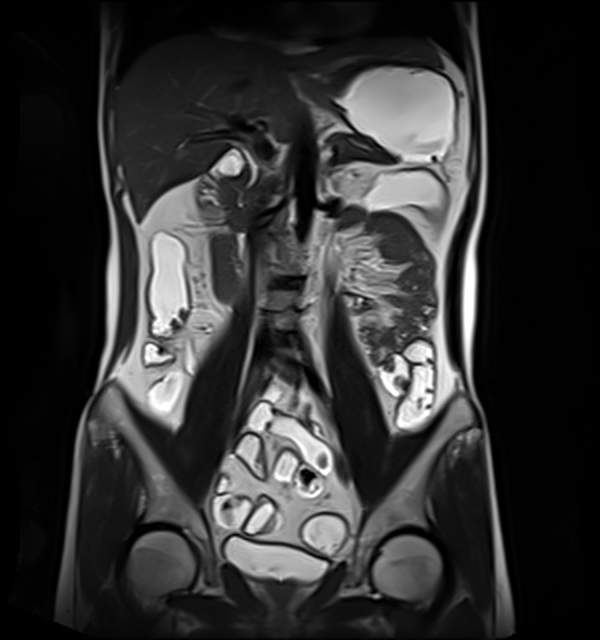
Coronal T2-weighted single-shot (HASTE) MR enterography.
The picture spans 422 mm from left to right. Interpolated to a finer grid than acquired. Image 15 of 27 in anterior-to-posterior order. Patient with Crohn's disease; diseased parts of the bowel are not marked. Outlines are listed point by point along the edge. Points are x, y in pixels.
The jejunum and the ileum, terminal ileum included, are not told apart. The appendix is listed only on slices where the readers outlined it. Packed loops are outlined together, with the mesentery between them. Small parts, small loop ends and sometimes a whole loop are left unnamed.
The stomach occupies outline (376, 64) (427, 66) (451, 78) (459, 96) (457, 141) (443, 159) (396, 163) (342, 121) (330, 98) (356, 72).
The duodenum appears in 2 parts: outline (228, 146) (241, 148) (247, 156) (249, 167) (239, 177) (224, 179) (219, 184) (225, 223) (208, 225) (196, 205) (196, 184) (208, 166); outline (238, 230) (243, 230) (247, 234) (245, 253) (243, 254) (243, 269) (245, 270) (243, 275) (236, 273) (234, 260) (230, 255) (230, 250) (234, 245) (234, 232).
The small intestine lies in 5 separate regions: outline (186, 342) (191, 342) (195, 352) (195, 371) (185, 376) (179, 399) (173, 409) (167, 413) (158, 413) (148, 405) (146, 392) (152, 382) (166, 372) (182, 369); outline (216, 234) (225, 234) (231, 240) (229, 259) (239, 282) (237, 295) (227, 301) (216, 299) (212, 293) (214, 276) (208, 246) (212, 236); outline (220, 474) (229, 476) (234, 494) (243, 494) (253, 500) (253, 507) (239, 529) (222, 529) (212, 519) (210, 500); outline (272, 384) (281, 390) (281, 397) (273, 405) (298, 420) (307, 418) (317, 422) (323, 439) (333, 450) (333, 469) (325, 478) (323, 493) (315, 499) (300, 497) (291, 485) (278, 483) (272, 477) (276, 454) (284, 446) (293, 448) (294, 444) (285, 437) (248, 427) (252, 408); outline (352, 206) (368, 212) (401, 214) (411, 222) (435, 258) (437, 315) (427, 337) (416, 337) (401, 350) (411, 364) (411, 375) (407, 391) (397, 399) (380, 385) (376, 368) (358, 337) (360, 316) (354, 315) (340, 301) (340, 292) (347, 288) (375, 298) (379, 302) (373, 312) (375, 319) (389, 324) (396, 310) (382, 296) (396, 291) (392, 282) (406, 264) (384, 263) (376, 249) (378, 236) (366, 235) (361, 223) (345, 229) (340, 227) (344, 212).
Cecum: outline (146, 340) (171, 346) (175, 352) (175, 361) (159, 367) (144, 367) (140, 361) (140, 348).
The ascending colon occupies outline (158, 230) (179, 236) (187, 246) (191, 313) (185, 327) (175, 334) (169, 345) (148, 337) (144, 303) (148, 242).
The transverse colon lies at outline (416, 166) (431, 168) (443, 180) (443, 197) (429, 209) (404, 207) (397, 211) (368, 211) (364, 207) (362, 198) (378, 172).
The descending colon appears in 2 parts: outline (416, 338) (429, 338) (435, 346) (433, 407) (429, 417) (415, 427) (400, 429) (394, 423) (396, 402) (408, 391) (414, 367) (402, 350); outline (444, 182) (449, 192) (449, 205) (441, 227) (436, 229) (420, 210) (429, 210) (444, 197).
The sigmoid colon appears in 3 parts: outline (244, 432) (255, 432) (263, 438) (267, 464) (265, 481) (256, 479) (234, 455) (234, 446); outline (260, 494) (267, 494) (277, 502) (283, 523) (279, 529) (265, 535) (246, 535) (240, 531) (240, 526) (250, 515); outline (318, 512) (337, 512) (349, 524) (349, 537) (335, 555) (318, 553) (304, 545) (298, 537) (300, 524) (308, 516).